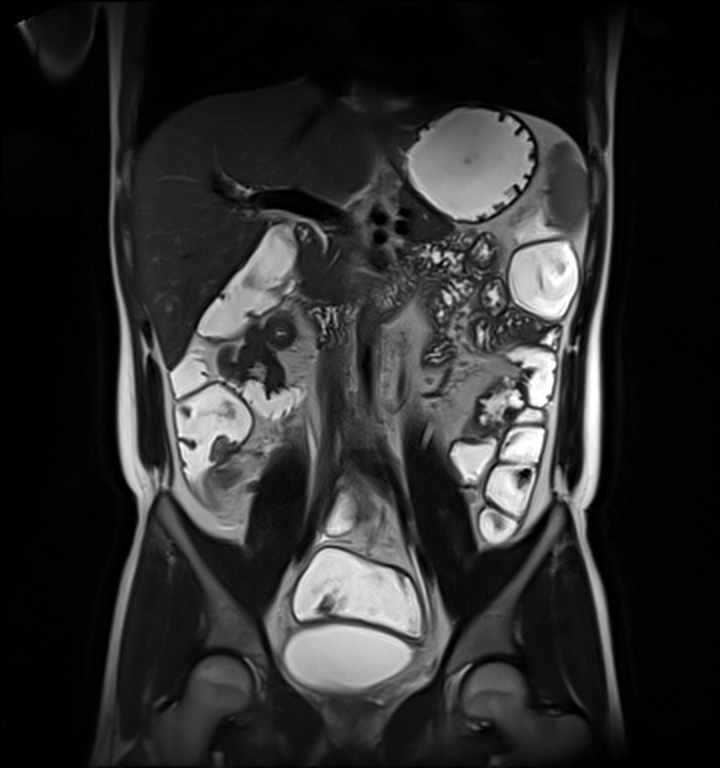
Coronal T2-weighted MRI of the abdomen and pelvis (MR enterography).
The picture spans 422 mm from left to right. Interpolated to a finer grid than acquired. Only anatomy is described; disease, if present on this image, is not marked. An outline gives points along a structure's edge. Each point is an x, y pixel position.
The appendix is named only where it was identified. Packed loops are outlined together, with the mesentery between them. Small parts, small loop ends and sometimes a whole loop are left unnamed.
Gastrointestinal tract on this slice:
- Stomach: outline (456, 104) (487, 104) (517, 114) (535, 134) (539, 148) (539, 165) (529, 187) (509, 209) (483, 223) (456, 223) (432, 211) (406, 187) (398, 171) (402, 148) (414, 132)
- Duodenum: outline (412, 246) (419, 246) (415, 256) (415, 283) (401, 309) (391, 319) (382, 319) (373, 309) (366, 309) (345, 343) (320, 347) (316, 330) (306, 319) (304, 308) (314, 302) (341, 304) (363, 298) (376, 282) (390, 275) (396, 262)
- Small intestine: outline (218, 438) (231, 440) (239, 448) (233, 460) (233, 467) (241, 476) (237, 485) (226, 487) (212, 477) (212, 470) (218, 462) (210, 454); outline (278, 312) (287, 312) (293, 318) (297, 337) (275, 355) (285, 370) (285, 381) (303, 390) (303, 401) (285, 421) (270, 421) (254, 413) (246, 400) (220, 379) (216, 356) (222, 346) (237, 344) (258, 322); outline (338, 492) (347, 492) (353, 498) (355, 525) (341, 537) (324, 537) (324, 522); outline (456, 230) (491, 232) (501, 246) (499, 273) (509, 301) (542, 322) (561, 326) (557, 381) (551, 401) (543, 409) (524, 407) (515, 414) (499, 440) (493, 463) (473, 487) (460, 483) (448, 459) (448, 446) (472, 417) (476, 398) (502, 376) (515, 376) (518, 368) (499, 353) (472, 349) (466, 337) (465, 319) (454, 319) (451, 324) (449, 335) (455, 344) (455, 357) (449, 363) (437, 369) (426, 369) (420, 363) (422, 348) (430, 337) (430, 324) (418, 292) (414, 291) (418, 258) (424, 242) (439, 240)
- Cecum: outline (178, 438) (213, 444) (209, 457) (217, 465) (203, 476) (203, 483) (207, 486) (207, 497) (213, 498) (219, 509) (202, 505) (188, 489) (174, 445)
- Ascending colon: outline (190, 354) (209, 364) (210, 380) (225, 382) (251, 408) (255, 427) (241, 447) (227, 437) (218, 437) (213, 443) (176, 439) (170, 374); outline (278, 222) (291, 224) (297, 232) (297, 255) (289, 272) (289, 277) (299, 282) (297, 289) (287, 301) (258, 317) (241, 337) (219, 345) (204, 341) (196, 333) (198, 318) (248, 259) (266, 230)
- Descending colon: outline (526, 408) (545, 410) (547, 414) (547, 443) (529, 515) (517, 535) (501, 543) (490, 543) (476, 531) (482, 486) (506, 430); outline (534, 210) (541, 210) (547, 223) (571, 242) (579, 260) (577, 293) (561, 321) (546, 321) (518, 307) (506, 283) (510, 254) (516, 247) (516, 222) (522, 214)
- Sigmoid colon: outline (322, 546) (343, 546) (409, 572) (419, 586) (425, 606) (425, 637) (410, 641) (355, 621) (298, 625) (290, 615) (288, 594) (312, 554)